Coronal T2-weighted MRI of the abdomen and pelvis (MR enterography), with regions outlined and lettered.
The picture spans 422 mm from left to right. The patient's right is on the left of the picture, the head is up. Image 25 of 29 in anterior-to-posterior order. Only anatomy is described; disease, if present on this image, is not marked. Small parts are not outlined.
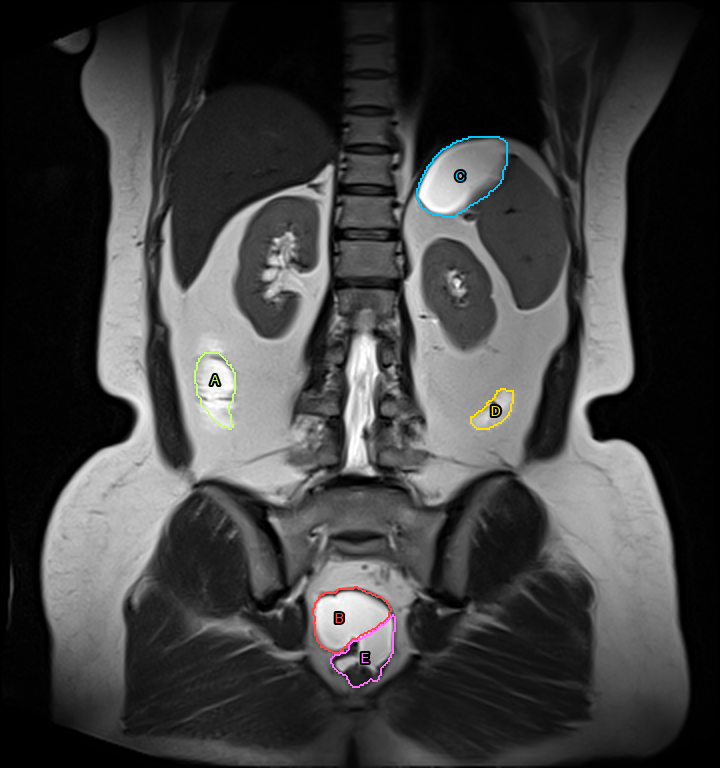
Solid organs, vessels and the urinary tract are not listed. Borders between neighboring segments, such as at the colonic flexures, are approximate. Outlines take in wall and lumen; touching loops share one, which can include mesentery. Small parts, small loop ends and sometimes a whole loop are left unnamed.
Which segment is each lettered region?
A: ascending colon
B: sigmoid colon
C: stomach
D: descending colon
E: rectum